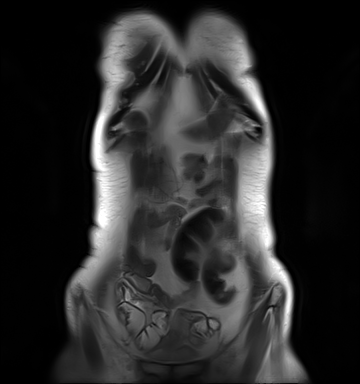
Bowel MRI (enterography), T2-weighted, coronal plane.
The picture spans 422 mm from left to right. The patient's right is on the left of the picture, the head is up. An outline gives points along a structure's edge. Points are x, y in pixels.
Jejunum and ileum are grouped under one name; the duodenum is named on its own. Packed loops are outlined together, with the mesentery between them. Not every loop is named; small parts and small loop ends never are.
Seen on this image: the stomach, the small intestine on both sides of the midline, the transverse colon and the sigmoid colon.
The stomach lies at outline 222,97 225,98 225,103 230,106 232,112 232,117 226,130 215,140 206,143 200,143 196,139 188,136 185,132 189,128 206,121.
The small intestine appears in 2 parts: outline 171,205 182,207 185,210 185,214 177,224 173,224 169,220 163,227 152,226 148,222 145,228 138,233 135,256 148,264 150,262 154,264 154,271 148,277 169,297 186,290 193,282 197,283 198,288 193,296 170,310 168,318 169,331 167,334 153,347 142,348 116,315 117,302 114,290 125,271 123,268 123,258 131,235 131,224 136,211 155,211 159,220, not counting the area inside outline 150,305 153,306 154,308 153,309 153,310 150,313 149,321 147,322 147,321 146,320 146,313 145,312 145,311 148,308 148,307; outline 179,308 200,311 208,317 216,318 220,322 220,328 208,337 195,339 191,335 189,327 174,317 175,311.
The transverse colon occupies outline 188,154 202,156 204,159 204,164 201,168 203,177 199,181 187,178 184,174 187,167 184,158.
The sigmoid colon appears in 2 parts: outline 204,209 213,210 214,219 211,222 211,229 207,236 191,237 195,246 186,254 186,257 197,266 197,275 193,280 186,281 174,271 172,264 173,249 177,236 186,220; outline 218,261 225,264 228,264 231,261 233,263 232,268 226,272 216,271 217,277 224,282 224,290 235,290 233,297 226,304 217,303 204,286 203,278 205,271 208,268 213,268.